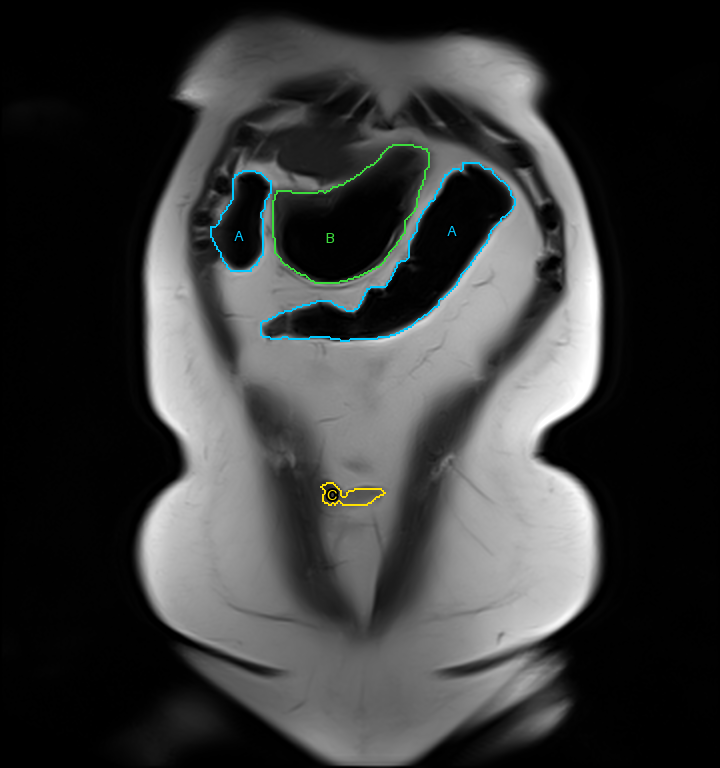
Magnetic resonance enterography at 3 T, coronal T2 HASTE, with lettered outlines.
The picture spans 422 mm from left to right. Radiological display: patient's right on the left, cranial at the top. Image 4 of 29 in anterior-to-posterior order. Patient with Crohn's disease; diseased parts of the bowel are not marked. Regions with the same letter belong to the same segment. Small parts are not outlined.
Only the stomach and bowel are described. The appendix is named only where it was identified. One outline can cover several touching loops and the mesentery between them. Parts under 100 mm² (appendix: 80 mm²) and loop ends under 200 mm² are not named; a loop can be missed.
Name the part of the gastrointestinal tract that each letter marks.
A: transverse colon
B: stomach
C: jejunum/ileum